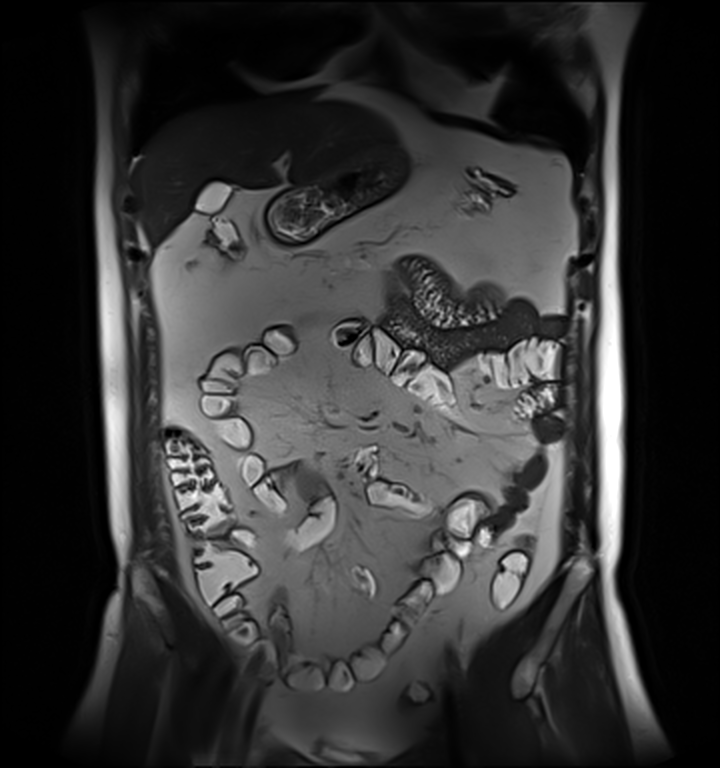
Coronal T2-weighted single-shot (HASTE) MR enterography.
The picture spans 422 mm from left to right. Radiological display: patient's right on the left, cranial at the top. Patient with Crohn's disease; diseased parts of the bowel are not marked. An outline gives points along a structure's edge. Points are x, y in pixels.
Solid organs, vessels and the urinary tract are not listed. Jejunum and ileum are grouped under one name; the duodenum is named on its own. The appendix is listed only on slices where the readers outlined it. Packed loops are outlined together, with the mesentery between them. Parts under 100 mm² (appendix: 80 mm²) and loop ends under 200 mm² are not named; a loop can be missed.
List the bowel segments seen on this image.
Seen on this image: the stomach, the jejunum/ileum on both sides of the midline, the cecum on the patient's right, the ascending colon on the patient's right, the transverse colon on both sides of the midline, the descending colon on the patient's left and the sigmoid colon on the patient's left.
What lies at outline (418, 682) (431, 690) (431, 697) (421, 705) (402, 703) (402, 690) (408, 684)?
Sigmoid colon.
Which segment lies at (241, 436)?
Jejunum/ileum.
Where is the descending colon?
Outline (520, 534) (533, 534) (537, 538) (531, 569) (517, 599) (507, 609) (498, 611) (488, 597) (488, 588) (492, 585) (490, 578) (498, 558) (514, 547) (514, 540).
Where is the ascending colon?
Outline (166, 426) (181, 426) (207, 446) (223, 488) (227, 521) (200, 521) (186, 531) (178, 517) (170, 470) (160, 443) (160, 430).